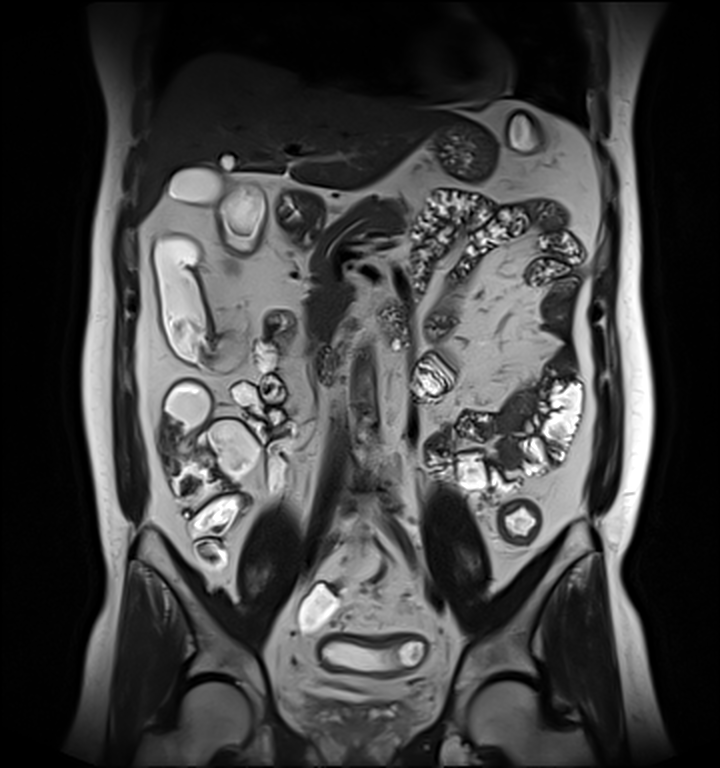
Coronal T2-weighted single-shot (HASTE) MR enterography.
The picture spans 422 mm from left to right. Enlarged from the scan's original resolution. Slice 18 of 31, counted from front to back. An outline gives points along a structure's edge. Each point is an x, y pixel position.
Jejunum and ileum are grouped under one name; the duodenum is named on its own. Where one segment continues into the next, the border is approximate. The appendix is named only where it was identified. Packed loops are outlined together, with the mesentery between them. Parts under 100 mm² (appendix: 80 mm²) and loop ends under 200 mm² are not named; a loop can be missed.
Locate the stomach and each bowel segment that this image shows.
Seen on this image: the stomach on both sides of the midline, the duodenum, the small intestine on both sides of the midline, the cecum on the patient's right, the ascending colon on the patient's right, the transverse colon on both sides of the midline and the sigmoid colon.
The stomach lies in 2 separate regions: outline 284,188 313,192 325,202 323,213 313,227 293,239 282,231 274,217 276,196; outline 454,114 483,124 499,144 495,171 481,183 454,179 434,157 432,138.
Duodenum, 2 separate parts: outline 320,348 327,348 339,356 339,365 327,379 320,379 312,363; outline 428,240 445,251 433,264 429,285 411,312 409,343 394,351 388,347 380,331 378,310 390,300 405,302 408,299 412,244 423,246.
Small intestine, 4 separate parts: outline 270,310 289,310 295,316 295,333 283,344 277,371 289,390 285,407 297,424 297,437 287,456 283,489 275,493 266,489 261,459 239,482 253,501 225,536 229,563 223,569 214,569 194,551 186,522 192,519 194,510 231,490 234,482 220,471 207,449 198,449 186,438 197,436 214,418 236,413 228,393 236,380 255,382 260,377 252,359 252,344 262,335 262,322; outline 318,580 339,586 341,605 329,623 315,633 304,635 296,625 296,610 302,596; outline 440,186 481,192 500,204 553,198 567,208 569,229 587,252 581,264 581,287 571,326 579,377 585,386 581,423 563,465 545,475 526,477 517,491 495,501 468,497 455,483 426,473 422,463 424,442 466,408 495,412 516,388 538,377 542,364 556,351 560,340 540,329 540,300 546,288 530,287 522,279 524,268 538,255 535,227 502,243 479,262 459,302 459,323 441,343 434,345 424,337 424,316 442,293 444,276 466,245 463,233 447,251 447,247 440,247 431,239 414,245 406,237 406,228 424,211 426,196; outline 432,348 439,350 457,368 457,383 437,401 426,403 410,393 408,382 414,364.
Cecum: outline 162,438 185,438 198,450 207,452 223,476 225,489 199,509 188,511 184,500 174,497 168,489 156,451.
The ascending colon appears in 2 parts: outline 184,376 201,380 213,392 213,415 189,437 158,439 160,400 168,386; outline 234,182 255,182 267,196 263,239 249,257 230,255 216,229 216,204.
The transverse colon lies in 2 separate regions: outline 170,232 189,234 203,248 197,269 213,327 218,334 243,346 243,361 231,373 206,373 186,365 172,355 164,341 158,325 150,246 156,236; outline 516,108 525,108 539,118 545,132 543,151 535,155 518,155 508,149 504,141 504,124 508,114.
The sigmoid colon appears in 2 parts: outline 334,632 368,636 417,632 429,640 429,655 417,669 389,679 328,673 318,665 314,650 322,636; outline 516,498 531,500 541,510 541,529 529,545 508,543 498,533 496,516 500,506.